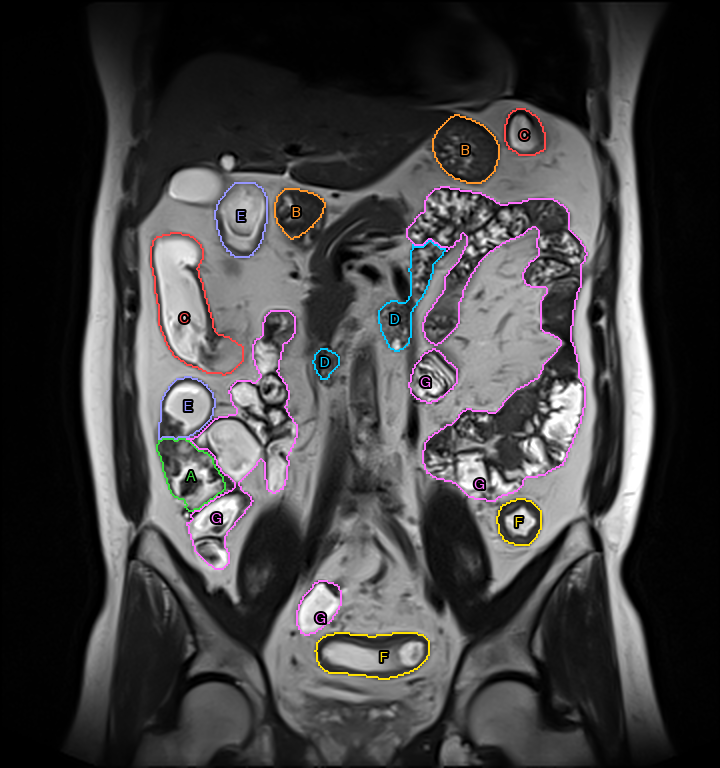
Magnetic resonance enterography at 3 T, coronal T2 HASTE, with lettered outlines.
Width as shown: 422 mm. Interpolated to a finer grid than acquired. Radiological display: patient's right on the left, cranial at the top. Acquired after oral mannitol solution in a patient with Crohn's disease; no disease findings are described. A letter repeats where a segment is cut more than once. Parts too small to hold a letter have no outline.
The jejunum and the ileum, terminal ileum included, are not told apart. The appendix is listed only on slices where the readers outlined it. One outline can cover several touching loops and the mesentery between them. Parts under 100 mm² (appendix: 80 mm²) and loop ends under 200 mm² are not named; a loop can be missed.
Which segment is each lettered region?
A: cecum
B: stomach
C: transverse colon
D: duodenum
E: ascending colon
F: sigmoid colon
G: small intestine